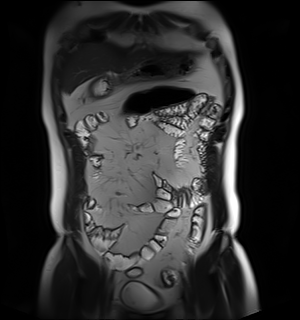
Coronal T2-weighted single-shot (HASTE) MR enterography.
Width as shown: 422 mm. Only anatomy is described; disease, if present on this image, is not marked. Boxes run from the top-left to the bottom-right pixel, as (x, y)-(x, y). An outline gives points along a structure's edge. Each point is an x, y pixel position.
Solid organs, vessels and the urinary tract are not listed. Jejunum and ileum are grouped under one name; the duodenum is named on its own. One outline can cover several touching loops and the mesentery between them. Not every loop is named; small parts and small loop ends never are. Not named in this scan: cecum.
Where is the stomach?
Outline (178, 52) (189, 52) (193, 57) (193, 68) (186, 75) (177, 78) (119, 85) (111, 91) (109, 95) (102, 98) (93, 97) (88, 90) (89, 84) (101, 76) (116, 76) (121, 73) (127, 72) (144, 60) (152, 59) (168, 53).
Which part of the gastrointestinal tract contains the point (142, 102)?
Transverse colon.
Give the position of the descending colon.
Box (190, 203)-(208, 224).
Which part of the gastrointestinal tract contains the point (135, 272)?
Sigmoid colon.
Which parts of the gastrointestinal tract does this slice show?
Seen on this image: the stomach on both sides, the jejunum/ileum on both sides, the transverse colon on both sides, the descending colon on the left side and the sigmoid colon.